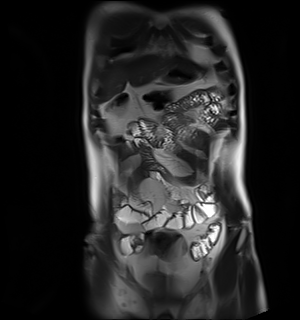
MR enterography, coronal T2-weighted HASTE.
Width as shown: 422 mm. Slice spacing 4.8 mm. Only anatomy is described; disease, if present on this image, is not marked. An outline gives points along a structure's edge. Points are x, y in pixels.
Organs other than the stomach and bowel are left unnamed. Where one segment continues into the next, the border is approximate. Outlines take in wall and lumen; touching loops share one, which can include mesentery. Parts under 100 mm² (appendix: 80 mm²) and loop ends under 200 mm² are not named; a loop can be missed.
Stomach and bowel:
- Stomach: outline 179,65 185,65 192,68 197,75 196,78 184,84 176,84 165,81 163,78 173,68
- Small bowel: outline 213,86 218,87 223,95 222,100 213,102 218,103 221,106 219,113 215,115 216,117 221,118 224,121 220,130 217,131 209,124 200,120 199,112 202,109 204,110 206,107 203,103 178,111 183,116 194,119 195,122 191,127 204,131 210,137 211,140 209,143 208,156 205,155 204,152 200,149 193,146 188,146 179,140 178,142 185,150 196,155 201,159 207,160 207,182 209,185 209,191 213,195 213,203 216,204 218,208 217,212 213,216 201,223 195,224 190,228 169,229 166,227 158,227 144,241 143,248 139,252 129,255 120,253 117,247 117,240 111,234 112,223 114,223 123,234 137,234 138,232 144,232 146,230 139,224 126,225 119,222 115,215 113,214 112,188 114,187 118,189 128,196 128,178 140,165 141,156 139,153 133,154 118,162 118,153 106,147 106,142 103,139 104,135 121,135 128,141 132,141 134,137 126,132 128,128 127,125 131,121 136,121 138,117 141,116 144,118 150,118 157,122 158,125 153,134 155,135 157,140 163,140 166,134 165,130 160,124 160,120 166,113 163,110 164,107 171,102 176,102 195,89 206,89, minus the area inside outline 154,149 162,149 166,153 173,154 190,167 193,172 183,176 173,174 165,166 156,160 153,153, outline 148,178 161,182 166,187 169,193 169,201 174,205 181,207 183,210 170,212 167,206 163,204 160,206 158,211 154,213 154,207 152,202 148,199 144,200 139,193 139,186 141,182 and outline 200,183 202,183 199,186 195,187 193,190 193,193 196,197 197,201 192,204 190,203 188,199 182,198 177,189 177,188 179,189 185,186 194,187
- Ascending colon: outline 119,95 123,98 123,101 126,104 116,112 105,111 104,108
- Transverse colon: outline 123,92 126,92 129,95 128,103 125,103 124,98 121,95; outline 166,90 170,90 172,92 172,99 159,110 155,110 149,102 142,98 143,94 149,93 151,91
- Sigmoid colon: outline 154,233 162,234 164,236 176,240 178,242 183,243 186,247 185,251 177,252 164,245 151,240 150,237; outline 217,222 221,224 221,232 219,234 217,242 212,246 203,258 194,261 190,256 191,243 201,242 203,240 200,236 207,231 208,226 211,223